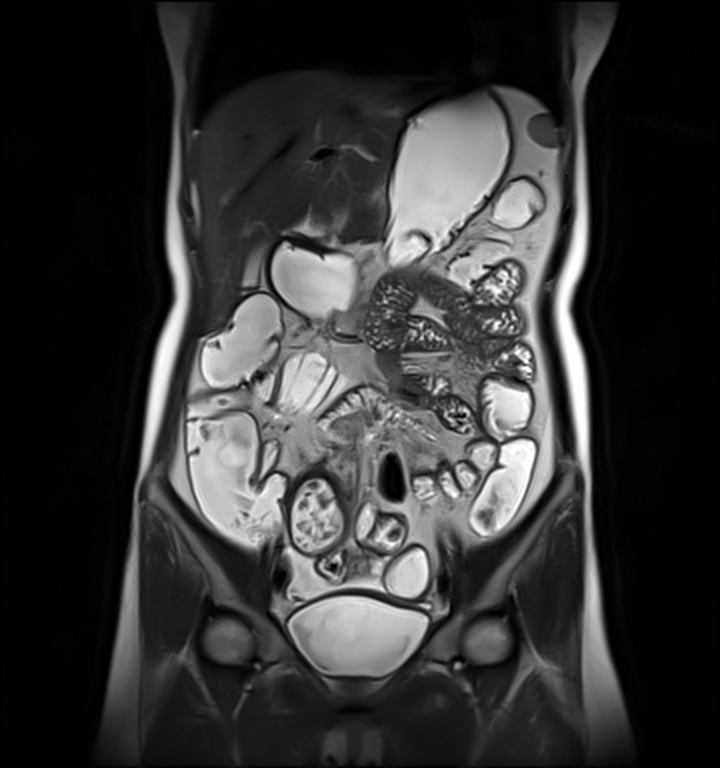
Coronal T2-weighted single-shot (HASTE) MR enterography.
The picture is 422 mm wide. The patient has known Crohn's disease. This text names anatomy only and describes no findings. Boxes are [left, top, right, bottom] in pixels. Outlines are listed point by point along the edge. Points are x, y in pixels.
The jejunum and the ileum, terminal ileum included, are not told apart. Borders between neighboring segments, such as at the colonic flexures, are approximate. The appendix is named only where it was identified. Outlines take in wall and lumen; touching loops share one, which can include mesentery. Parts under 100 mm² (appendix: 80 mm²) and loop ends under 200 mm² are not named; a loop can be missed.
The stomach appears in 2 parts: box [264, 232, 361, 321]; box [382, 86, 513, 267].
Small bowel, 3 separate parts: outline 268,438 279,438 283,442 283,457 275,462 265,485 258,489 254,485 254,468; box [286, 462, 407, 585]; outline 506,258 517,258 527,270 527,283 515,303 527,320 523,339 535,358 535,379 529,384 535,396 535,411 515,437 497,446 495,463 467,495 445,507 424,507 416,490 410,489 412,472 429,468 436,456 450,462 461,460 464,446 472,437 471,433 462,435 446,429 429,409 412,409 411,415 435,432 433,441 413,431 386,427 375,439 364,443 360,441 359,417 347,422 347,439 339,447 324,445 314,437 316,416 340,392 356,384 386,387 388,374 380,367 374,350 358,337 372,288 380,276 396,270 427,270 443,278 456,292 469,294, not counting the area inside outline 420,300 423,300 430,306 433,306 439,312 439,315 422,315 421,313 414,313 414,306 and outline 418,356 451,360 470,374 481,374 473,388 473,407 454,391 447,373 434,371.
The cecum lies at box [186, 466, 289, 553].
The ascending colon occupies box [184, 388, 263, 475].
The transverse colon appears in 2 parts: outline 256,290 269,292 281,306 285,333 280,362 296,350 315,350 351,382 349,389 340,391 307,417 274,417 267,407 250,403 241,387 208,387 200,375 198,354 202,342 225,328 236,304; outline 516,176 531,176 543,188 547,200 545,209 523,229 510,231 507,237 511,240 511,253 490,269 469,293 460,293 444,279 446,264 452,256 494,229 490,223 492,202.
The descending colon is seen at outline 524,434 533,436 539,444 537,469 533,473 526,473 521,467 506,469 502,465 500,448.
The sigmoid colon appears in 3 parts: box [378, 452, 407, 505]; box [382, 544, 431, 601]; box [466, 462, 533, 537].